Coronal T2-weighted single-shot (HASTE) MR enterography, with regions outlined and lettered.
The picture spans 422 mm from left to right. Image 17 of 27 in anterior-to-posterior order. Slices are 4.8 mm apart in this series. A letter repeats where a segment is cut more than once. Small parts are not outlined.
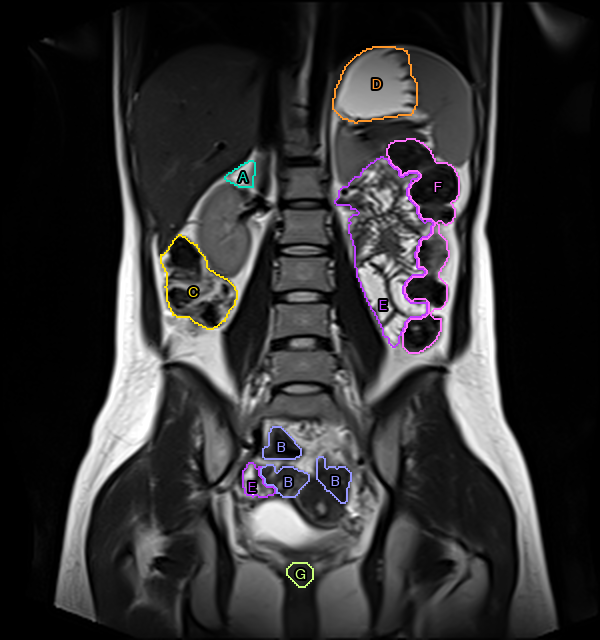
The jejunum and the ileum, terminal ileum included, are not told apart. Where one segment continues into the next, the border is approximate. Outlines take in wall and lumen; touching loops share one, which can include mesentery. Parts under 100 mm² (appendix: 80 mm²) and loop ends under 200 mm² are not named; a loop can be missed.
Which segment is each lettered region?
A: duodenum
B: sigmoid colon
C: ascending colon
D: stomach
E: jejunum/ileum
F: descending colon
G: rectum